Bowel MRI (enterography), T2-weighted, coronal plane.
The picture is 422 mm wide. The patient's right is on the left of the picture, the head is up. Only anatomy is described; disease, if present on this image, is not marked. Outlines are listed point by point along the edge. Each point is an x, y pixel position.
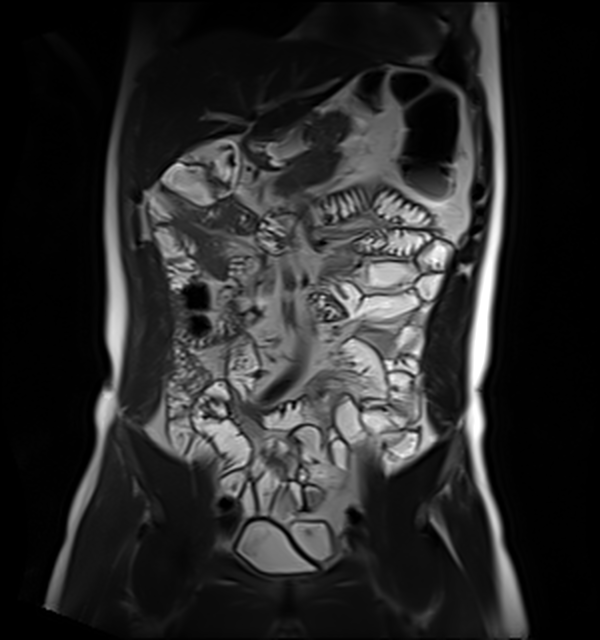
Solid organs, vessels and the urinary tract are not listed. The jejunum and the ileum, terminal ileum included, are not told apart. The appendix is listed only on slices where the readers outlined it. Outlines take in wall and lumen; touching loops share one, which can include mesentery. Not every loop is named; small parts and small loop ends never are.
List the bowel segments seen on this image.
Seen on this image: the stomach on both sides of the midline, the small intestine on both sides of the midline, the ascending colon to the right of the midline, the transverse colon on both sides of the midline, the descending colon to the left of the midline and the sigmoid colon.
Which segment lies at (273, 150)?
Stomach.
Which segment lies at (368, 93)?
Transverse colon.
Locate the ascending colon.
Outline 194,282 205,282 209,286 209,311 190,309 186,305 184,290; outline 188,316 205,316 209,320 211,331 205,337 190,335 186,321.